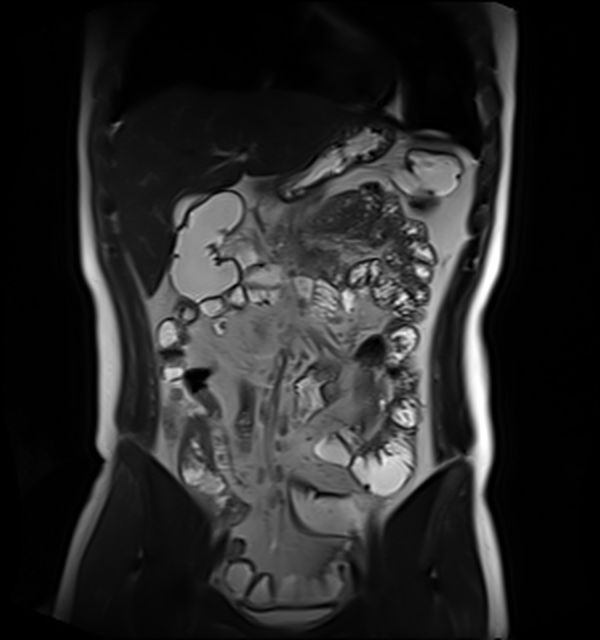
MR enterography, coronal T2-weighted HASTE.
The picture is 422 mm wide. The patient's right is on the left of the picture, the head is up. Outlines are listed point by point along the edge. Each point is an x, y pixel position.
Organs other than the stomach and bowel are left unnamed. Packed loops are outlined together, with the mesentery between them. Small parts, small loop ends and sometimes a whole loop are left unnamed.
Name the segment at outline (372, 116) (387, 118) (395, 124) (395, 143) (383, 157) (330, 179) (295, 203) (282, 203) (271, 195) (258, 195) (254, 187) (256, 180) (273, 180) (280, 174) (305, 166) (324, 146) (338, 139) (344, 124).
Stomach.
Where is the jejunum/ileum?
Outline (368, 180) (383, 184) (399, 198) (408, 218) (421, 220) (427, 226) (429, 243) (437, 254) (429, 284) (431, 297) (425, 306) (425, 317) (417, 324) (419, 343) (409, 356) (411, 365) (419, 372) (417, 395) (421, 402) (421, 421) (415, 438) (415, 471) (405, 491) (387, 499) (372, 499) (364, 497) (352, 485) (341, 467) (312, 455) (310, 444) (318, 436) (342, 424) (349, 424) (352, 428) (362, 425) (362, 418) (354, 407) (354, 384) (360, 366) (352, 354) (362, 340) (381, 334) (392, 314) (389, 309) (378, 307) (367, 291) (362, 291) (351, 311) (346, 313) (340, 309) (333, 315) (326, 315) (319, 307) (304, 301) (291, 283) (286, 283) (277, 303) (250, 303) (239, 311) (230, 311) (223, 335) (216, 335) (210, 318) (203, 315) (187, 326) (189, 341) (183, 348) (185, 367) (213, 368) (207, 387) (221, 406) (221, 417) (208, 419) (207, 425) (215, 449) (225, 448) (229, 454) (229, 465) (222, 467) (221, 473) (229, 489) (249, 504) (249, 513) (243, 521) (230, 527) (214, 513) (212, 504) (188, 487) (178, 475) (178, 448) (184, 424) (188, 416) (201, 412) (202, 406) (185, 389) (181, 399) (172, 399) (172, 386) (160, 379) (156, 326) (160, 320) (172, 315) (178, 300) (185, 298) (197, 304) (208, 298) (217, 298) (237, 286) (254, 266) (277, 260) (274, 255) (276, 242) (299, 242) (304, 246) (337, 250) (339, 259) (346, 264) (379, 258) (383, 247) (372, 249) (357, 241) (312, 229) (312, 218) (330, 196) (353, 190), minus the area inside outline (386, 352) (387, 381) (391, 386) (391, 391) (395, 392) (393, 399) (390, 399) (385, 406) (385, 409) (389, 410) (391, 413) (385, 420) (381, 431) (377, 435) (366, 439) (361, 444) (363, 453) (360, 453) (360, 440) (362, 439) (362, 436) (358, 432) (376, 421) (378, 410) (380, 409) (380, 404) (378, 403) (376, 396) (384, 395) (384, 392) (380, 387) (380, 380) (378, 379) (375, 383) (370, 381) (370, 376) (376, 369) (376, 366) (373, 363) (370, 363) (370, 360) (375, 360) (380, 356) (385, 356); outline (232, 538) (245, 540) (242, 558) (251, 560) (258, 572) (274, 576) (317, 574) (336, 550) (343, 550) (349, 560) (345, 585) (329, 603) (311, 607) (252, 609) (245, 601) (234, 597) (224, 583) (224, 570) (228, 560) (234, 557) (230, 553); outline (244, 382) (255, 388) (255, 423) (249, 437) (240, 437) (234, 427) (236, 414) (240, 409) (240, 386).
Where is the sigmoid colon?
Outline (290, 478) (303, 480) (332, 496) (355, 492) (365, 514) (363, 527) (357, 535) (318, 537) (302, 533) (288, 511) (286, 486); outline (318, 358) (335, 360) (341, 366) (343, 375) (341, 379) (328, 381) (323, 386) (321, 397) (325, 407) (313, 421) (302, 423) (296, 421) (290, 411) (294, 384) (304, 368).
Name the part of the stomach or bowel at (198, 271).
Transverse colon.
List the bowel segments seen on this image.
This slice shows the stomach, the jejunum/ileum on both sides, the transverse colon on both sides, the descending colon on the left side and the sigmoid colon.